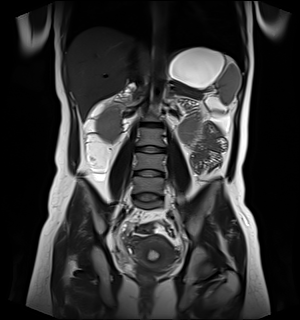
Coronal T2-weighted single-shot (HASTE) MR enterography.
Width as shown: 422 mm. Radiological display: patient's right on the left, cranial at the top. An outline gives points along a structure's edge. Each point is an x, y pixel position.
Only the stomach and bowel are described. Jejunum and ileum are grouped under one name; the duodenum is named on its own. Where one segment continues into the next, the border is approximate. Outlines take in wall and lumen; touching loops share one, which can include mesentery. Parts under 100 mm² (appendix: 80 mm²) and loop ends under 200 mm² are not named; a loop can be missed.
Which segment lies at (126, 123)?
Duodenum.
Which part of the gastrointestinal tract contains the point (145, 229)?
Small bowel.
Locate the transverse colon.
Outline 220,112 226,112 231,115 231,123 229,126 228,132 225,133 222,131 210,119 211,115 215,115.
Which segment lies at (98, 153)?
Ascending colon.
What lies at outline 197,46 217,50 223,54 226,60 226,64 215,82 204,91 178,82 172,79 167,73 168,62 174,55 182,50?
Stomach.
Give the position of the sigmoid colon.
Outline 162,218 163,218 165,221 173,228 174,231 173,234 175,236 174,239 172,239 171,238 172,237 167,234 162,225 159,224 154,228 153,222 151,221 157,220 160,222.
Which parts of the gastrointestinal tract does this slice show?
Seen on this image: the stomach to the left of the midline, the duodenum, the small bowel, the ascending colon to the right of the midline, the transverse colon to the left of the midline, the descending colon to the left of the midline, the sigmoid colon and the rectum.